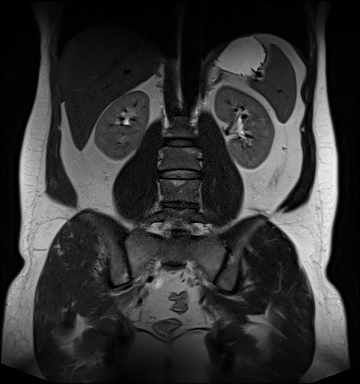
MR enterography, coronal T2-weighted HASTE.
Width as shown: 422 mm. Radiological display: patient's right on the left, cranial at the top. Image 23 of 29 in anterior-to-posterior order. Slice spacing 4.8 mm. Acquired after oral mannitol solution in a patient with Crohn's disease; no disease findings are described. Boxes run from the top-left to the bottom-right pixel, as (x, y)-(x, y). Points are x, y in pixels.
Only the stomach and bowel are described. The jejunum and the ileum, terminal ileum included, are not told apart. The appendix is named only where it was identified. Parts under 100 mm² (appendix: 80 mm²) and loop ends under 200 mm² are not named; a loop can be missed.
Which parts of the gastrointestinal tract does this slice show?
The slice passes through the stomach to the left of the midline, the sigmoid colon and the rectum.
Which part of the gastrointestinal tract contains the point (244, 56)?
Stomach.
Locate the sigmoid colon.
Box (169, 291)-(187, 300).
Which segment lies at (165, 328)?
Rectum.